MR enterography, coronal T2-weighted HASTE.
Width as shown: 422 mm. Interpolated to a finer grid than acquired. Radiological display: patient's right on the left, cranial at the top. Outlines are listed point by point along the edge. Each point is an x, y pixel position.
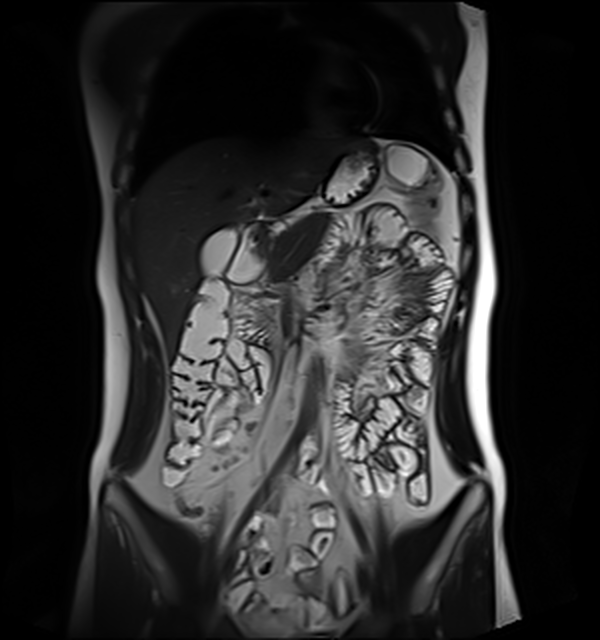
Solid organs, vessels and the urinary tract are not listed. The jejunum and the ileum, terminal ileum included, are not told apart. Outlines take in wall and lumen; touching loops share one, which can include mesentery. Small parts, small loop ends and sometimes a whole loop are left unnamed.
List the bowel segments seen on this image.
The slice passes through the stomach, the duodenum on both sides of the midline, the small intestine (jejunum and ileum) on both sides of the midline, the appendix to the right of the midline, the cecum to the right of the midline, the ascending colon to the right of the midline, the transverse colon to the left of the midline, the descending colon to the left of the midline and the sigmoid colon to the left of the midline.
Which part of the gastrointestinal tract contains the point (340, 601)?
Sigmoid colon.
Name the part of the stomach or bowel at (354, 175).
Stomach.
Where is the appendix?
Outline (180, 492) (183, 494) (184, 506) (186, 504) (188, 506) (201, 506) (203, 513) (195, 517) (186, 517) (178, 509) (176, 503) (176, 498).
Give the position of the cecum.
Outline (168, 464) (175, 464) (180, 468) (187, 466) (187, 479) (183, 485) (170, 487) (164, 483) (162, 474).
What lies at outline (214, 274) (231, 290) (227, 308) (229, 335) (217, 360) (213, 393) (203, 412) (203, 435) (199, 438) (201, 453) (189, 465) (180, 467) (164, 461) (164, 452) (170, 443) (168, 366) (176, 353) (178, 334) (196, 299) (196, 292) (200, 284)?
Ascending colon.
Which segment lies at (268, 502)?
Small intestine (jejunum and ileum).